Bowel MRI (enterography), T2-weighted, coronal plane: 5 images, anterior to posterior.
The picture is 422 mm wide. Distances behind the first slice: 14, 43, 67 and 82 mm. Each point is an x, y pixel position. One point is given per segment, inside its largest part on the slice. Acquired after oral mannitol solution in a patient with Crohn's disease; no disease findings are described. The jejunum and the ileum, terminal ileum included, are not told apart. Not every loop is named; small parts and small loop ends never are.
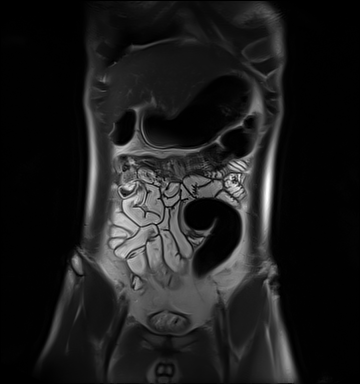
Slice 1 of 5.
Stomach (222, 102), small intestine (jejunum and ileum) (122, 218), transverse colon (237, 143), sigmoid colon (199, 215).
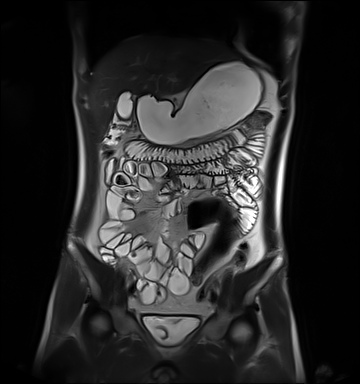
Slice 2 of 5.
Stomach (228, 92), small intestine (jejunum and ileum) (251, 213), ascending colon (119, 127), transverse colon (260, 118), descending colon (239, 260), sigmoid colon (200, 213).
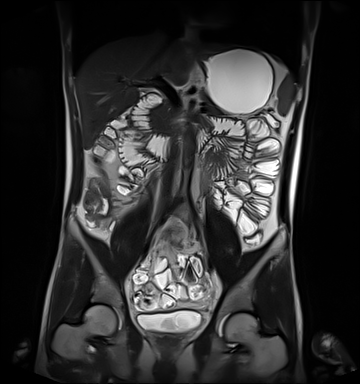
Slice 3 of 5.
Stomach (239, 81), duodenum (158, 145), small intestine (jejunum and ileum) (269, 189), cecum (97, 208), ascending colon (102, 150), transverse colon (273, 122), descending colon (255, 239), sigmoid colon (175, 235).
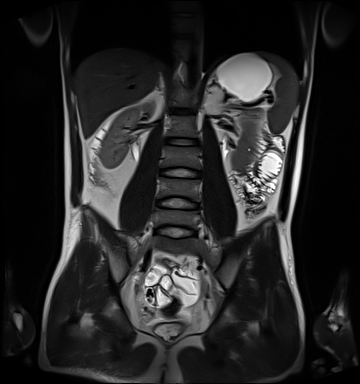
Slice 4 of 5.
Stomach (245, 76), small intestine (jejunum and ileum) (275, 170), cecum (97, 180), ascending colon (93, 160), descending colon (278, 141), sigmoid colon (170, 264), rectum (168, 331).
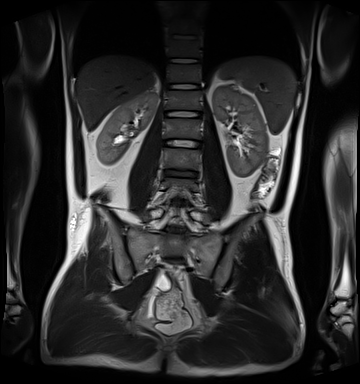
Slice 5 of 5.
Small intestine (jejunum and ileum) (163, 283), descending colon (263, 185), sigmoid colon (174, 283), rectum (172, 318).
Course from stomach to rectum: stomach on slices 1, 2, 3 and 4; duodenum on slice 3; small intestine (jejunum and ileum) on slices 1, 2, 3, 4 and 5; cecum on slices 3 and 4; ascending colon on slices 2, 3 and 4; transverse colon on slices 1, 2 and 3; descending colon on slices 2, 3, 4 and 5; sigmoid colon on slices 1, 2, 3, 4 and 5; rectum on slices 4 and 5.